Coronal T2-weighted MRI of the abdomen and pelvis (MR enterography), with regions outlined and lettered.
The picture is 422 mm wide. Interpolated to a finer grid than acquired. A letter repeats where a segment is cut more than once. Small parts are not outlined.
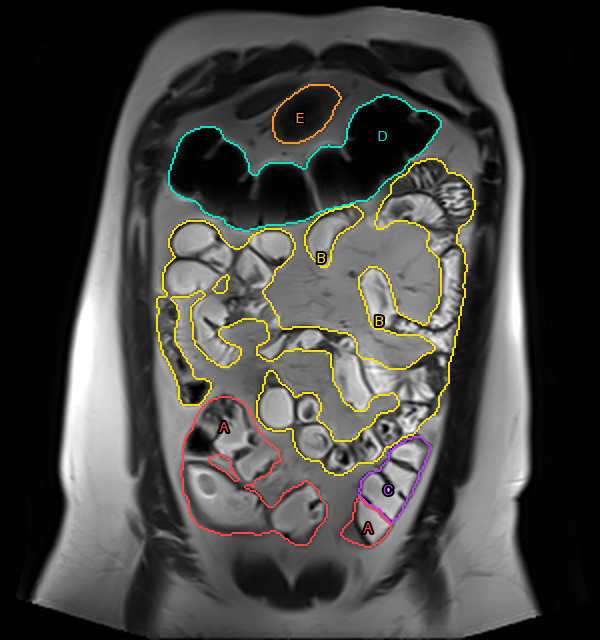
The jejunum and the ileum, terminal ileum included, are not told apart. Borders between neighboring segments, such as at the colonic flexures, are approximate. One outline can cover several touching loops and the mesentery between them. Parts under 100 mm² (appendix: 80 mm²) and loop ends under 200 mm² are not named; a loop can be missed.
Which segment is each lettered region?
A: sigmoid colon
B: jejunum/ileum
C: descending colon
D: transverse colon
E: stomach